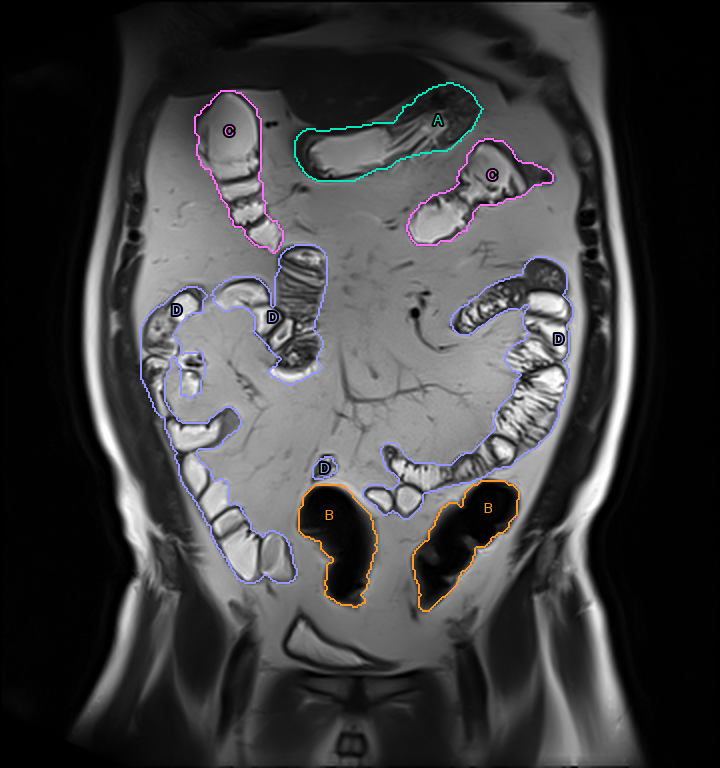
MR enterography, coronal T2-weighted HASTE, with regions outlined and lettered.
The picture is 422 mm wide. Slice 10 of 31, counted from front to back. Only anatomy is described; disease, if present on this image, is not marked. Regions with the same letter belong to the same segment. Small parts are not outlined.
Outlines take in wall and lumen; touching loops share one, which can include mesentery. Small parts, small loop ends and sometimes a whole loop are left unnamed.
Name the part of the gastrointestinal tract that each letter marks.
A: stomach
B: sigmoid colon
C: transverse colon
D: jejunum/ileum